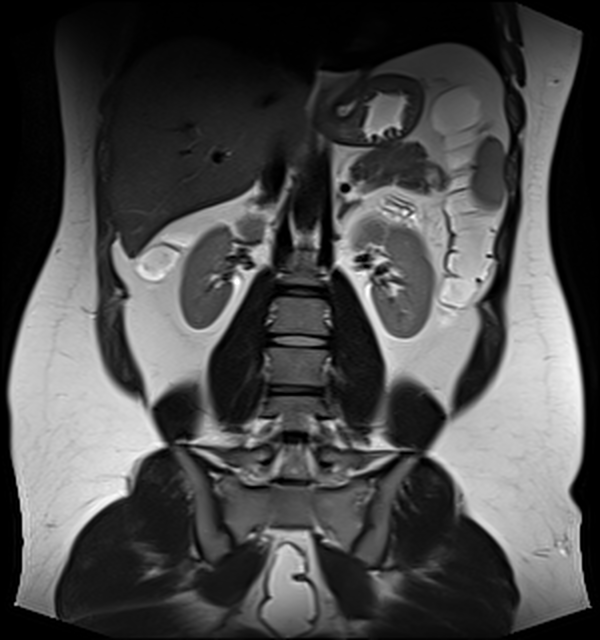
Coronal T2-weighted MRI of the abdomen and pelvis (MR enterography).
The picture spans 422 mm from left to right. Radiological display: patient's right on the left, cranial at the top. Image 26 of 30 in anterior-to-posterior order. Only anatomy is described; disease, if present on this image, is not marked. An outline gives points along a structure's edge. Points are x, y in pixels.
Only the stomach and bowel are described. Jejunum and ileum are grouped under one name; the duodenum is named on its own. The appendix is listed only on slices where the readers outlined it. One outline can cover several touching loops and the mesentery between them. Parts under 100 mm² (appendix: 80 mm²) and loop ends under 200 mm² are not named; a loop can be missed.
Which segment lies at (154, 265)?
Ascending colon.
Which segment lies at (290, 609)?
Rectum.
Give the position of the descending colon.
Outline (440, 92) (481, 104) (481, 119) (477, 124) (471, 160) (471, 189) (479, 207) (495, 222) (495, 261) (491, 273) (469, 305) (445, 327) (438, 323) (438, 290) (444, 277) (444, 254) (448, 243) (442, 200) (450, 189) (452, 172) (446, 165) (444, 144) (430, 127) (428, 117) (430, 106).
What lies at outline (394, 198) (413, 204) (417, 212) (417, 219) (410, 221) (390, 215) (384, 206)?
Small intestine.
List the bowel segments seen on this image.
Seen on this image: the stomach on the patient's left, the small intestine on the patient's left, the ascending colon on the patient's right, the descending colon on the patient's left and the rectum.